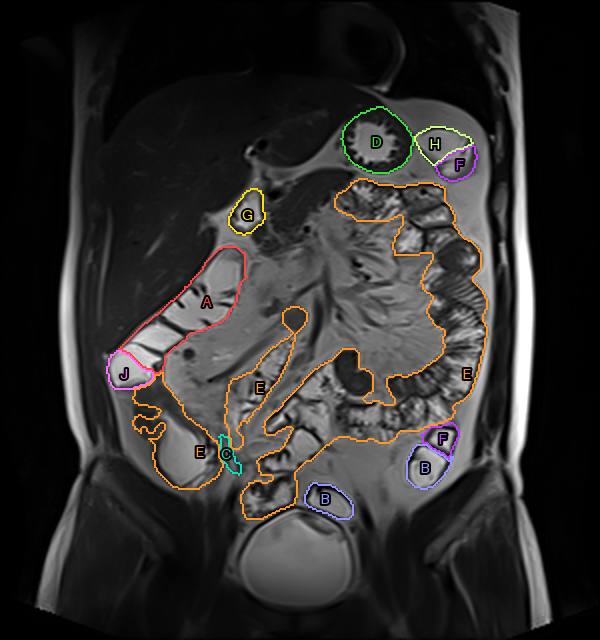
Coronal T2-weighted single-shot (HASTE) MR enterography, with regions outlined and lettered.
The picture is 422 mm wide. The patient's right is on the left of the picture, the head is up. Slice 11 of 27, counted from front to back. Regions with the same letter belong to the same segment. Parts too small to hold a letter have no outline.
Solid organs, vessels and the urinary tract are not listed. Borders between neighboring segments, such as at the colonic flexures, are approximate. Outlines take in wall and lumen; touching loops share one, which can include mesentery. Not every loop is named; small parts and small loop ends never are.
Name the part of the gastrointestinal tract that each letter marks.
A: ascending colon
B: sigmoid colon
C: appendix
D: stomach
E: jejunum/ileum
F: descending colon
G: duodenum
H: transverse colon
J: cecum